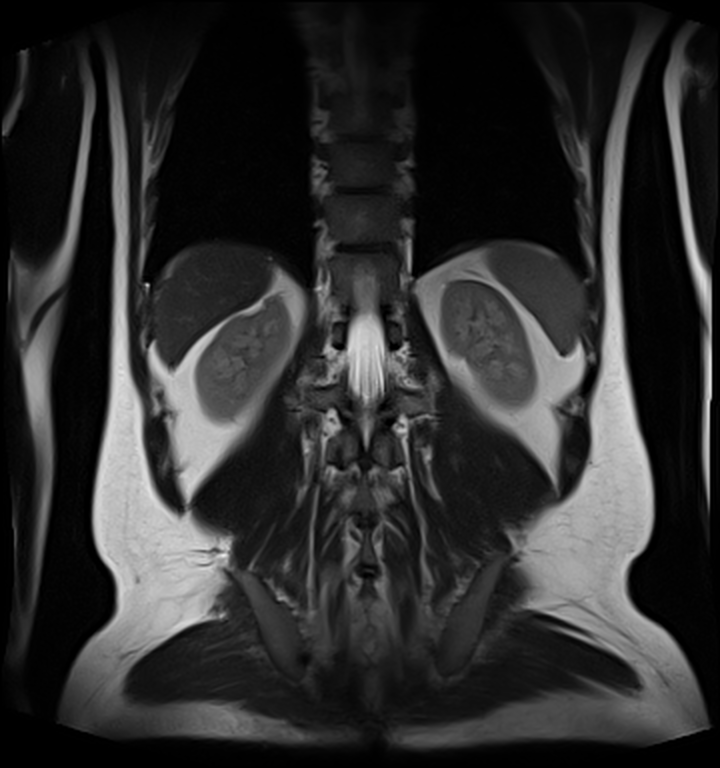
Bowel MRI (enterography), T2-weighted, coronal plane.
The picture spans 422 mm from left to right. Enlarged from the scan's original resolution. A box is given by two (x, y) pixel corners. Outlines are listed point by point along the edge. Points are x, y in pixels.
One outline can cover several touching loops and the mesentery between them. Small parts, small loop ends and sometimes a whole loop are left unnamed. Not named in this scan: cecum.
No stomach, small bowel, colon or rectum is identified on this slice.